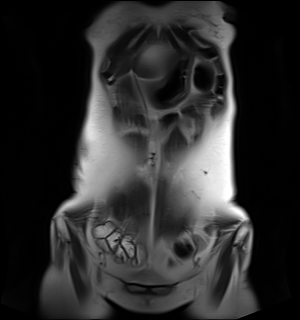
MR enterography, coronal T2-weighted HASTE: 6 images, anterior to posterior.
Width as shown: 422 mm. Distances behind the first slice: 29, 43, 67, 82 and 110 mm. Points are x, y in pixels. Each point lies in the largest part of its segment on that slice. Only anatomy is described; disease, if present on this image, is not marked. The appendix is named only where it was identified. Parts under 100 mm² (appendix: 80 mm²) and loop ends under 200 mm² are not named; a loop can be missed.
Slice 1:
Stomach (171, 90), small bowel (101, 231), transverse colon (203, 78), sigmoid colon (184, 250).
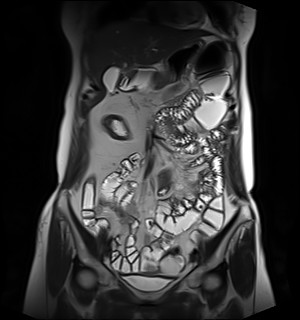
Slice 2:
Stomach (140, 78), small bowel (206, 198), transverse colon (209, 67), sigmoid colon (213, 217).
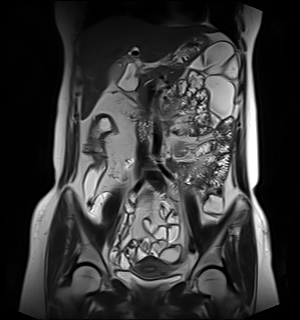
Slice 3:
Stomach (184, 55), duodenum (129, 82), small bowel (201, 149), cecum (87, 150), ascending colon (102, 125), transverse colon (222, 90), descending colon (231, 69), sigmoid colon (213, 204).
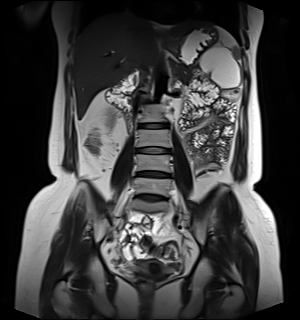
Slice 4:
Stomach (197, 41), duodenum (119, 95), small bowel (196, 102), cecum (93, 148), ascending colon (94, 135), transverse colon (211, 59), descending colon (228, 76), sigmoid colon (169, 250), rectum (143, 286).
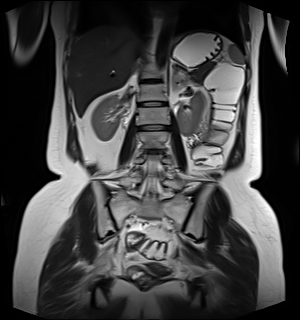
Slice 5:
Stomach (195, 49), duodenum (126, 110), small bowel (195, 138), descending colon (224, 83), sigmoid colon (154, 250), rectum (136, 273).
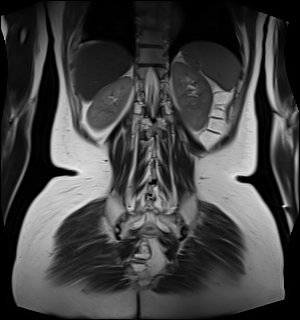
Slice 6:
Descending colon (217, 120), rectum (143, 252).
In order along the tract: stomach (slices 1, 2, 3, 4 and 5); duodenum (slices 3, 4 and 5); small bowel (slices 1, 2, 3, 4 and 5); cecum (slices 3 and 4); ascending colon (slices 3 and 4); transverse colon (slices 1, 2, 3 and 4); descending colon (slices 3, 4, 5 and 6); sigmoid colon (slices 1, 2, 3, 4 and 5); rectum (slices 4, 5 and 6).